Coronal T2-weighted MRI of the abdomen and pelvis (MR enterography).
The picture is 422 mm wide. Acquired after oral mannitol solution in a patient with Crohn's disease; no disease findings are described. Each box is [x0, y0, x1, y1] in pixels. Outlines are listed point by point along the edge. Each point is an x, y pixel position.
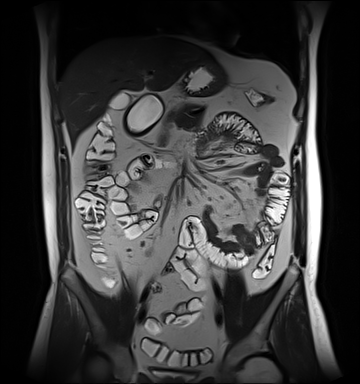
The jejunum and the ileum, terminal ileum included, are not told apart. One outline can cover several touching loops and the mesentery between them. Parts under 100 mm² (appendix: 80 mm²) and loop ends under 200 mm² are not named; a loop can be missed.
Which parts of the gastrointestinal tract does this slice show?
This slice shows the stomach on both sides, the duodenum, the small bowel on both sides, the cecum on the right side, the ascending colon on the right side, the transverse colon on both sides, the descending colon on the left side and the sigmoid colon on both sides.
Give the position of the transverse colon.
Outline 106,114 110,116 112,121 113,138 99,131 96,131 97,123; box [244, 88, 266, 107].
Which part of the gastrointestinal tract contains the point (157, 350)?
Sigmoid colon.
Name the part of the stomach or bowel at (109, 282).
Cecum.